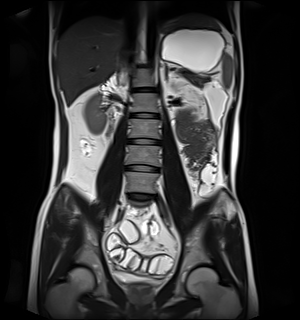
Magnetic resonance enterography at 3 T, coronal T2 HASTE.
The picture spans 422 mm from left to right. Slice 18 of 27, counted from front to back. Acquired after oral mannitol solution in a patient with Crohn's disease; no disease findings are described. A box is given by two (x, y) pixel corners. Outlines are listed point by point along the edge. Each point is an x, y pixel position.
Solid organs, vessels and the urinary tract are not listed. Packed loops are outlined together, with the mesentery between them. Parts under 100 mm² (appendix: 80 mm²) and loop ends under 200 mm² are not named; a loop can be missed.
{"stomach": "box (160, 28)-(226, 73)", "duodenum": "outline (114, 72) (118, 74) (118, 88) (116, 91) (106, 97) (110, 103) (108, 108) (117, 114) (115, 121) (112, 122) (106, 113) (106, 111) (109, 109) (103, 108) (100, 106) (102, 101) (102, 95) (99, 92) (99, 87)", "small intestine": "outline (111, 232) (117, 233) (126, 245) (123, 256) (118, 263) (113, 262) (106, 252) (105, 241) (107, 236); box (140, 219)-(159, 237); box (167, 96)-(184, 106); outline (186, 109) (193, 110) (193, 112) (196, 114) (199, 119) (207, 119) (214, 131) (214, 141) (207, 153) (207, 160) (198, 171) (198, 183) (195, 190) (193, 187) (194, 181) (190, 176) (184, 159) (180, 153) (184, 145) (179, 141) (175, 128) (175, 116) (177, 112)", "ascending colon": "box (79, 137)-(91, 156)", "descending colon": "outline (210, 82) (218, 82) (227, 92) (228, 100) (222, 117) (220, 134) (217, 140) (218, 162) (215, 182) (211, 194) (203, 198) (197, 193) (199, 171) (208, 160) (208, 153) (215, 141) (215, 131) (208, 119) (206, 101) (201, 94) (202, 88)", "sigmoid colon": "box (117, 219)-(141, 245); box (119, 247)-(174, 275)"}